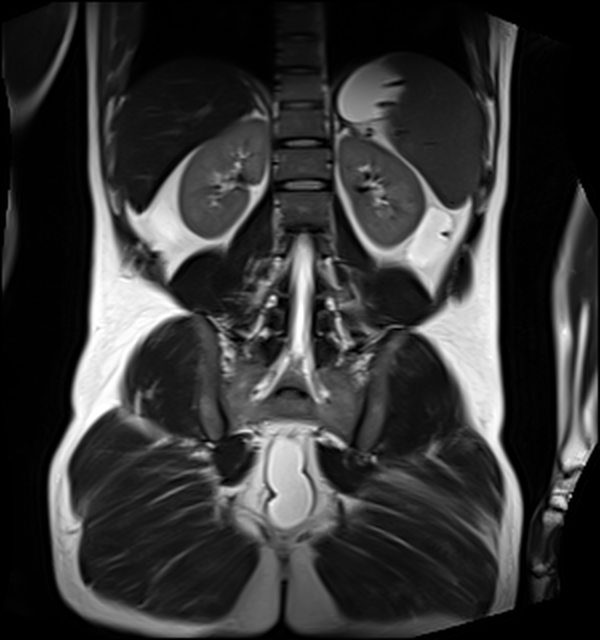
Magnetic resonance enterography at 3 T, coronal T2 HASTE.
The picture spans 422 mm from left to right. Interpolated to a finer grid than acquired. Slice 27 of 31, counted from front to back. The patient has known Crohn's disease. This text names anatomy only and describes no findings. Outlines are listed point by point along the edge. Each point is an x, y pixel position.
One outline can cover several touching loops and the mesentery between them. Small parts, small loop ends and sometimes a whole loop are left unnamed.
This slice shows the stomach on the patient's left, the descending colon on the patient's left and the rectum.
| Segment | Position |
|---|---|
| stomach | outline 366,60 381,64 401,76 405,82 403,93 397,105 377,121 369,125 346,125 334,115 330,98 348,72 |
| descending colon | outline 426,204 447,208 455,214 455,225 441,255 435,263 422,269 406,259 404,250 416,235 418,220 |
| rectum | outline 272,434 293,434 303,440 309,456 305,471 311,476 313,489 317,492 309,521 293,533 282,533 270,527 260,515 266,495 262,464 |